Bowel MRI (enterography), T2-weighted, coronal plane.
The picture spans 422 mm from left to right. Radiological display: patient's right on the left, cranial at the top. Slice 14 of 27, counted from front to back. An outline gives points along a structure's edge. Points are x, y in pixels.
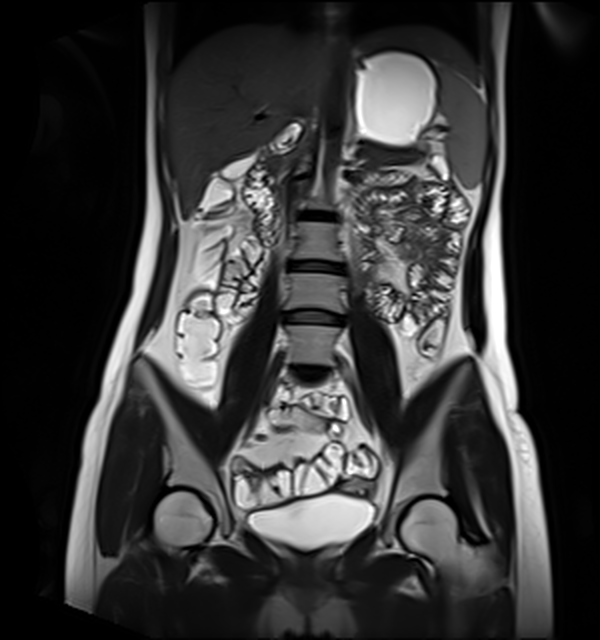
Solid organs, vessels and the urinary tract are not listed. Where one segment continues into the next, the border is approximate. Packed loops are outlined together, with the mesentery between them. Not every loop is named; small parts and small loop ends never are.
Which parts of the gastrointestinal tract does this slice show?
This slice shows the stomach to the left of the midline, the duodenum, the small intestine (jejunum and ileum) on both sides of the midline, the ascending colon to the right of the midline, the transverse colon to the right of the midline, the descending colon to the left of the midline and the sigmoid colon to the left of the midline.
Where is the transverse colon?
Outline (214, 176) (223, 176) (235, 186) (233, 209) (223, 216) (223, 221) (231, 224) (235, 231) (225, 246) (217, 274) (219, 281) (210, 287) (202, 283) (203, 277) (192, 273) (192, 264) (200, 237) (200, 228) (194, 225) (194, 212) (206, 184).
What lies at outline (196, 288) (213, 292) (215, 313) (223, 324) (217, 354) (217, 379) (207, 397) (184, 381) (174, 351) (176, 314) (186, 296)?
Ascending colon.
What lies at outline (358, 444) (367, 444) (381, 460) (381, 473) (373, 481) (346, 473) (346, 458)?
Sigmoid colon.
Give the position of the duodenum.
Outline (290, 120) (303, 122) (305, 133) (289, 153) (270, 155) (265, 160) (267, 171) (275, 178) (275, 193) (281, 206) (281, 229) (277, 243) (273, 247) (264, 247) (252, 231) (252, 214) (240, 197) (240, 188) (258, 152).